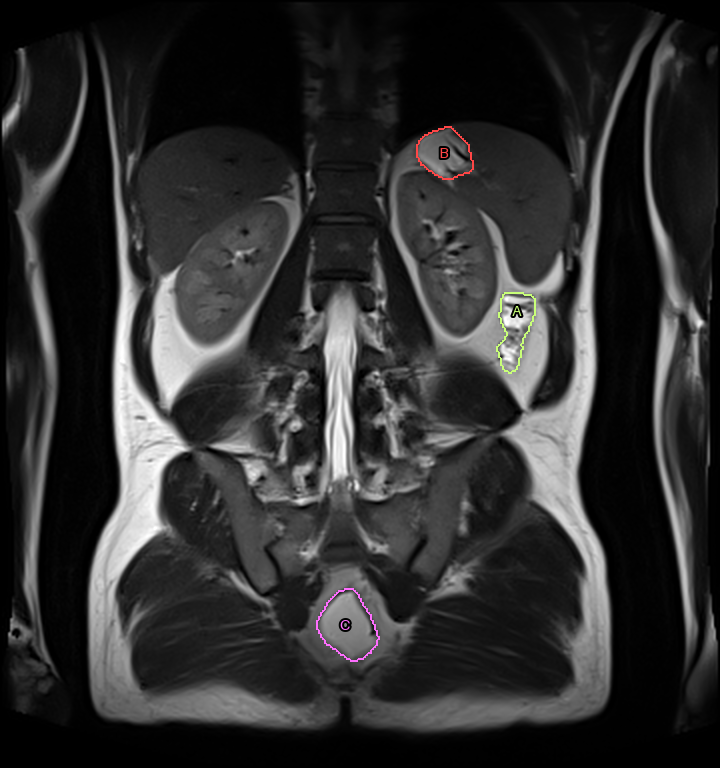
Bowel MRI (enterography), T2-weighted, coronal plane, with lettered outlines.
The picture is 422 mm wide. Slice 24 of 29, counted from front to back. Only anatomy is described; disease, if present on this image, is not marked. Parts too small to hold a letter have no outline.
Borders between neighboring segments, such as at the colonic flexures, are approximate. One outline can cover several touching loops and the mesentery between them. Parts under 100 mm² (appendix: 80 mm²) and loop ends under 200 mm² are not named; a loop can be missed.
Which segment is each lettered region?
A: descending colon
B: stomach
C: rectum